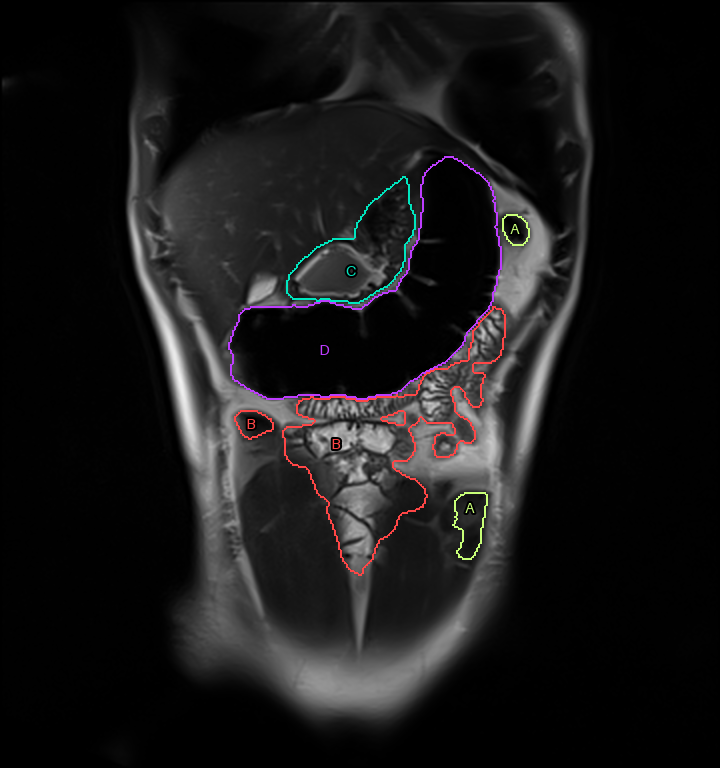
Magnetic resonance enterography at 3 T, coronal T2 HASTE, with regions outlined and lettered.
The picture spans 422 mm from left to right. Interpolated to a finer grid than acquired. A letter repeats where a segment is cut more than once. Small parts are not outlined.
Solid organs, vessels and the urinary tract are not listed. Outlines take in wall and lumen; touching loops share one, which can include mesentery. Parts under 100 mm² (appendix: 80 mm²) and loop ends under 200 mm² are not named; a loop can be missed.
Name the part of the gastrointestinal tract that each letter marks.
A: descending colon
B: jejunum/ileum
C: stomach
D: transverse colon